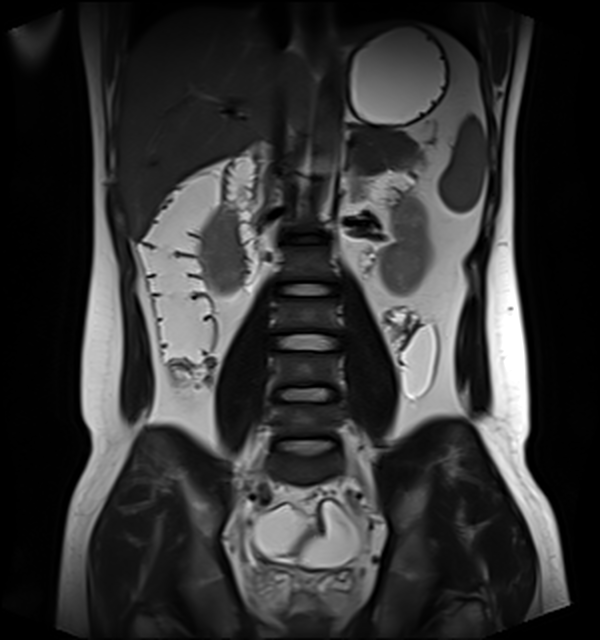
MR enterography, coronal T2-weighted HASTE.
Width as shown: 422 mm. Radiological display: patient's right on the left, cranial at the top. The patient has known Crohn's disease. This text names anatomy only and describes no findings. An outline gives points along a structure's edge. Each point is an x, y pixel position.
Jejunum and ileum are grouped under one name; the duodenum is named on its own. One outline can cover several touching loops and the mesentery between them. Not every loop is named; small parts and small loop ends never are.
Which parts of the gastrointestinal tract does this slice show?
Seen on this image: the stomach to the left of the midline, the duodenum to the right of the midline, the small intestine to the left of the midline, the appendix to the right of the midline, the cecum to the right of the midline, the ascending colon to the right of the midline, the transverse colon to the right of the midline, the descending colon to the left of the midline, the sigmoid colon on both sides of the midline and the rectum.
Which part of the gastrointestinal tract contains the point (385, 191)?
Descending colon.
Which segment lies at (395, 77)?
Stomach.
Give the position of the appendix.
Outline 210,356 215,356 213,381 209,385 204,385 204,378 208,375 208,362 206,361 206,358 209,358.
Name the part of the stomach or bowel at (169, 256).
Ascending colon.
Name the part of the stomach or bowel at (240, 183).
Duodenum.
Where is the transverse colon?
Outline 226,158 229,161 223,166 219,205 216,209 194,185 188,174.